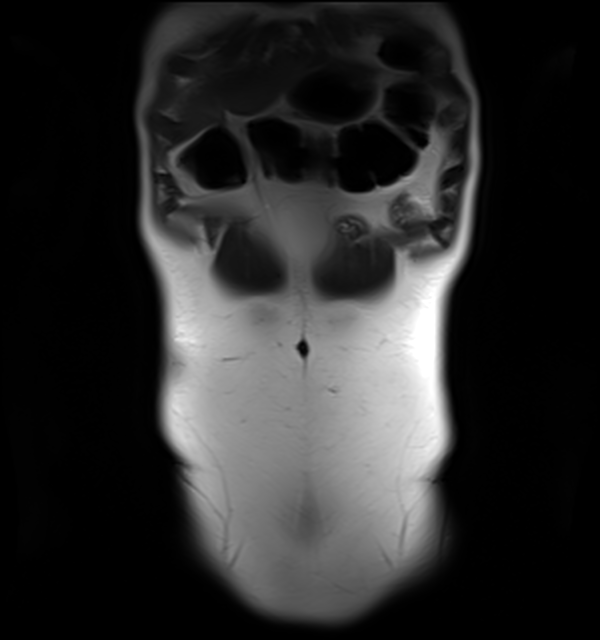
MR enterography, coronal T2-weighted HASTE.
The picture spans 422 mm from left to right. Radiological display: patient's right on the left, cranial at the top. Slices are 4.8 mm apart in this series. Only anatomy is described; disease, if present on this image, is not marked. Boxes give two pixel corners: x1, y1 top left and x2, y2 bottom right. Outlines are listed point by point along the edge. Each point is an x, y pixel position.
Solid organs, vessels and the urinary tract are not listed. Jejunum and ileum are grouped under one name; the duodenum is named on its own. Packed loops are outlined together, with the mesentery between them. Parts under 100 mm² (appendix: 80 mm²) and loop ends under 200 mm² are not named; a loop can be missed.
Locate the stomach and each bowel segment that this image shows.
Stomach: box x1=286 y1=54 x2=387 y2=123.
The small intestine appears in 2 parts: box x1=336 y1=216 x2=369 y2=237; box x1=390 y1=194 x2=413 y2=227.
The transverse colon appears in 3 parts: box x1=174 y1=124 x2=247 y2=189; box x1=246 y1=116 x2=419 y2=193; box x1=382 y1=76 x2=435 y2=149.